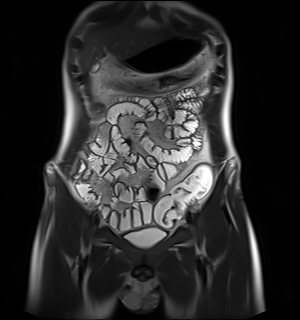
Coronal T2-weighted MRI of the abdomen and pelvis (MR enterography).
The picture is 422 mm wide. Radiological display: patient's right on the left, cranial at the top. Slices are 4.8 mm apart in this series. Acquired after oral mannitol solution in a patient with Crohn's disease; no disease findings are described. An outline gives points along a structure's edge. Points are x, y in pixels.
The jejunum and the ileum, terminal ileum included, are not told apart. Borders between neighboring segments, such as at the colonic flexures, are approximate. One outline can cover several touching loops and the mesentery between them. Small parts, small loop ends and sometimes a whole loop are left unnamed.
The stomach lies at outline 197,35 204,35 206,37 202,49 187,63 179,67 154,73 140,73 126,66 121,61 123,58 132,56 141,51 142,52 155,45 178,40 186,40.
The small intestine (jejunum and ileum) lies at outline 199,82 203,83 210,90 204,97 202,109 198,115 200,126 203,130 202,148 184,163 182,170 175,177 167,181 164,189 162,189 155,183 150,183 147,186 147,188 144,191 145,199 152,205 151,222 149,224 122,232 112,228 101,217 95,205 87,204 78,195 74,188 74,183 71,179 71,176 76,171 78,159 80,157 85,157 84,151 87,148 87,143 94,137 97,126 101,121 100,119 97,118 97,110 100,108 102,115 104,116 108,107 115,103 119,96 141,96 152,99 157,96 165,96 167,93 178,89 190,87, minus the area inside outline 125,116 135,116 140,119 140,120 137,120 132,124 132,131 138,140 138,145 145,152 145,155 133,151 131,140 123,135 121,128 119,126 119,121 121,117, outline 155,120 158,120 160,122 166,124 162,130 162,135 168,140 173,140 176,147 162,147 160,145 156,144 150,137 148,134 148,126 146,122 152,122, outline 119,157 121,157 122,158 121,164 119,166 115,167 115,165 118,162, outline 146,171 150,171 148,180 142,185 131,185 126,183 126,180 130,176 137,173 143,174, outline 93,173 96,175 97,183 99,185 109,189 110,195 108,202 102,202 102,194 97,192 90,183 90,178 and outline 119,202 127,204 128,206 119,210 118,209 115,208 116,205.
The transverse colon occupies outline 203,59 206,61 206,63 197,77 182,87 169,92 138,94 134,92 122,91 103,83 116,78 146,79 170,72 175,73 198,63.
Descending colon: outline 199,162 209,164 213,167 212,186 207,194 200,198 193,194 185,185 179,183 176,184.
The sigmoid colon occupies outline 151,184 159,187 160,197 175,185 183,185 192,193 196,202 187,208 185,214 175,223 173,227 169,229 163,228 152,220 152,209 154,203 148,201 146,197 146,192.